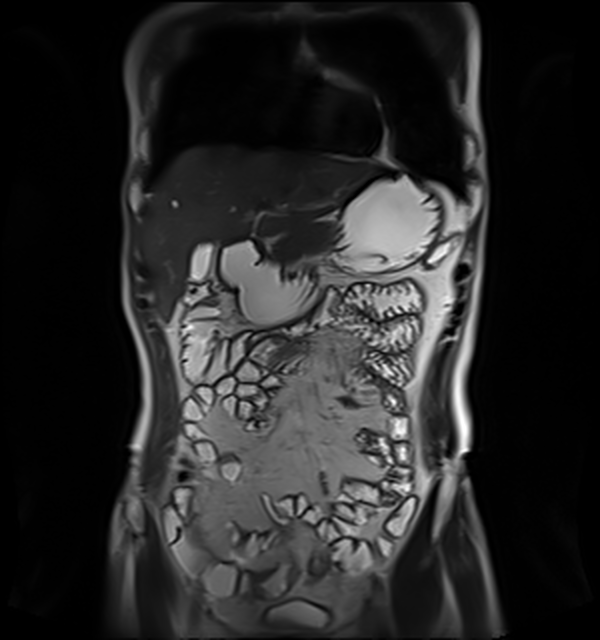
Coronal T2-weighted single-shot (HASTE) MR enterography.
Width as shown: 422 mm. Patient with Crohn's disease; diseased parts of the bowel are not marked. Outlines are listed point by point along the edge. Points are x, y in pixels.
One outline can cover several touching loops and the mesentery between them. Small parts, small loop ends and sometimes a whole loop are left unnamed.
The slice passes through the stomach on both sides of the midline, the small intestine on both sides of the midline, the ascending colon to the right of the midline, the transverse colon on both sides of the midline and the sigmoid colon to the left of the midline.
{"stomach": "outline (398, 172) (415, 178) (433, 190) (443, 202) (445, 217) (439, 243) (421, 261) (399, 271) (375, 275) (352, 275) (318, 263) (321, 297) (305, 317) (261, 331) (244, 321) (236, 309) (234, 294) (220, 283) (216, 275) (216, 256) (222, 246) (242, 238) (253, 238) (270, 258) (283, 266) (286, 274) (295, 272) (302, 264) (323, 260) (332, 251) (344, 204) (368, 180)", "small intestine": "outline (400, 278) (413, 278) (427, 296) (423, 335) (413, 350) (415, 375) (405, 386) (415, 470) (413, 491) (391, 507) (376, 509) (353, 535) (342, 535) (329, 545) (322, 543) (309, 525) (294, 519) (287, 526) (291, 533) (285, 543) (243, 562) (246, 568) (261, 572) (280, 564) (291, 566) (290, 554) (295, 558) (299, 573) (279, 599) (241, 595) (208, 599) (200, 584) (188, 577) (172, 557) (162, 535) (160, 510) (168, 503) (170, 492) (176, 486) (187, 486) (192, 480) (201, 482) (193, 488) (199, 541) (214, 556) (227, 558) (232, 548) (226, 522) (235, 522) (246, 530) (276, 527) (262, 507) (262, 494) (277, 500) (286, 494) (301, 492) (327, 514) (330, 504) (340, 493) (340, 482) (344, 478) (377, 482) (386, 475) (386, 468) (372, 463) (360, 453) (354, 441) (360, 428) (383, 434) (388, 429) (390, 417) (380, 403) (378, 388) (371, 383) (362, 383) (352, 371) (362, 342) (343, 329) (324, 326) (334, 321) (344, 286) (350, 282) (371, 280) (387, 284); outline (318, 328) (307, 336) (309, 349) (297, 371) (281, 376) (283, 385) (271, 398) (269, 406) (273, 416) (269, 431) (244, 431) (242, 422) (230, 417) (220, 407) (219, 401) (199, 422) (217, 451) (235, 454) (243, 466) (239, 479) (233, 483) (219, 475) (204, 475) (190, 442) (180, 433) (182, 400) (194, 386) (215, 384) (231, 374) (248, 348) (256, 342) (272, 336) (301, 336); outline (314, 548) (327, 554) (329, 569) (313, 589) (304, 589) (302, 578) (308, 571) (308, 556)", "ascending colon": "outline (182, 454) (189, 456) (197, 466) (197, 473) (191, 481) (184, 481) (176, 475) (176, 462)", "transverse colon": "outline (206, 276) (219, 290) (221, 327) (228, 336) (238, 332) (273, 330) (303, 320) (320, 305) (328, 286) (343, 286) (343, 293) (331, 323) (301, 335) (272, 335) (256, 341) (247, 348) (231, 373) (215, 383) (190, 385) (182, 377) (178, 361) (178, 322) (184, 311) (182, 296) (188, 282); outline (454, 232) (461, 232) (461, 243) (435, 269) (424, 271) (420, 262) (442, 238)", "sigmoid colon": "outline (410, 494) (419, 498) (415, 515) (405, 533) (393, 540) (393, 551) (385, 563) (374, 563) (361, 573) (338, 573) (330, 567) (330, 558) (326, 553) (330, 544) (342, 536) (363, 538) (373, 544) (374, 536) (382, 531) (382, 524) (388, 514)"}